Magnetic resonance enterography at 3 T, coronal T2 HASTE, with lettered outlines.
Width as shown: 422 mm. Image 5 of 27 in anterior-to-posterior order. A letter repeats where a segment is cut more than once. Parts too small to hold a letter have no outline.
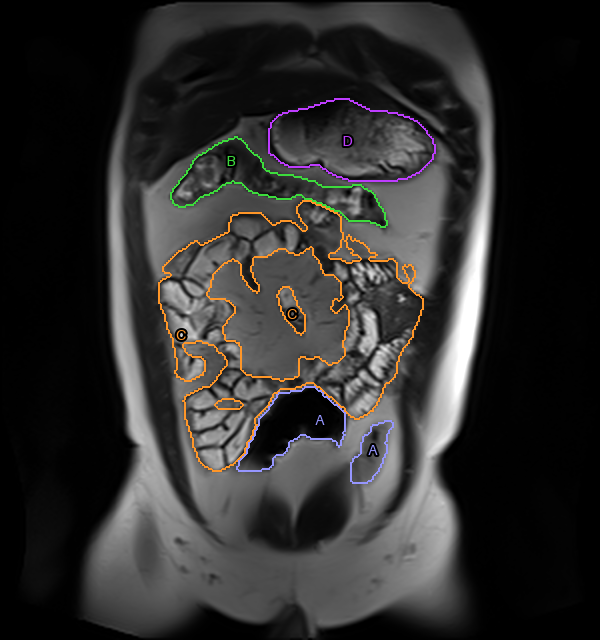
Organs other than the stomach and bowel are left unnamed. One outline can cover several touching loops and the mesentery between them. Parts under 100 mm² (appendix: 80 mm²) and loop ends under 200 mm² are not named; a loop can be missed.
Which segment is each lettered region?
A: sigmoid colon
B: transverse colon
C: small intestine (jejunum and ileum)
D: stomach